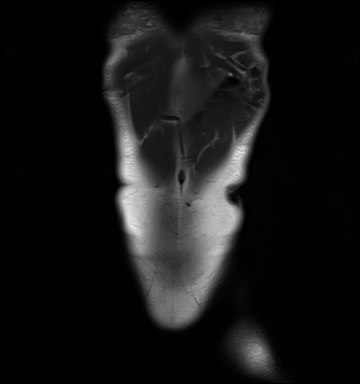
Bowel MRI (enterography), T2-weighted, coronal plane.
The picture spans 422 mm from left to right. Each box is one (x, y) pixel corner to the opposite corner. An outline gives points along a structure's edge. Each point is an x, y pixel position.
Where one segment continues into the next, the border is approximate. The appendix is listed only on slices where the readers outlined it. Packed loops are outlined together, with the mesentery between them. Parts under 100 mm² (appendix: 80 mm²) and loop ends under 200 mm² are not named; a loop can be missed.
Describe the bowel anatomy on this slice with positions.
The stomach lies at outline 227,76 235,76 245,80 248,84 245,93 217,116 203,121 198,120 196,117 197,113 213,98 222,81.